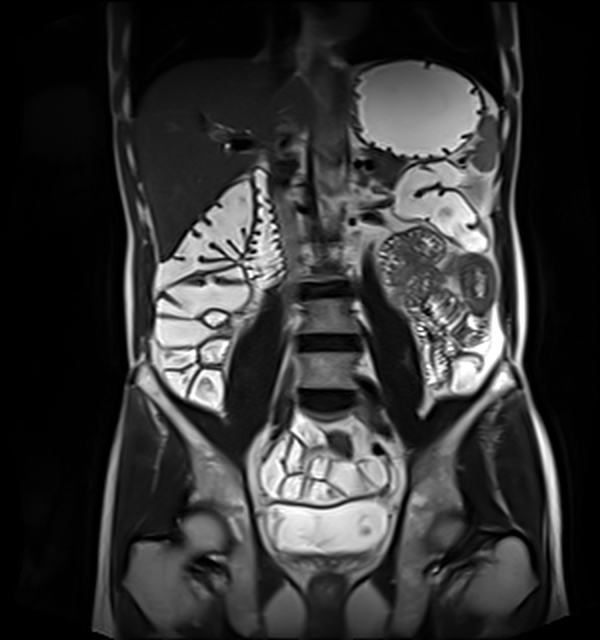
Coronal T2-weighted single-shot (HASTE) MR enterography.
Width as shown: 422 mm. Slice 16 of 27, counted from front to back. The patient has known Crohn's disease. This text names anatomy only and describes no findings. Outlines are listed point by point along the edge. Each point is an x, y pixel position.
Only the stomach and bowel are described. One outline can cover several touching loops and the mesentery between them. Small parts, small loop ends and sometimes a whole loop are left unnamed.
Seen on this image: the stomach to the left of the midline, the duodenum to the right of the midline, the small intestine on both sides of the midline, the cecum to the right of the midline, the ascending colon to the right of the midline, the descending colon to the left of the midline and the sigmoid colon.
{"stomach": "outline 398,58 421,58 451,66 469,76 481,90 485,100 481,125 459,151 447,157 426,157 412,163 378,151 358,139 354,131 352,101 356,74 370,64", "duodenum": "outline 254,166 263,166 269,172 269,191 287,258 285,279 277,287 265,291 252,291 242,277 240,267 240,258 254,227 256,186 250,175", "small intestine": "outline 206,310 225,310 231,326 231,341 221,366 223,401 219,409 200,407 188,401 162,383 156,373 160,367 158,352 164,346 199,348 214,335 214,330 200,321; outline 310,420 315,420 323,430 325,443 305,450 304,470 312,458 363,458 371,456 372,446 379,444 397,468 397,487 387,497 352,499 333,509 316,509 303,503 268,497 256,479 258,462 282,432 292,433 290,426 294,422 307,424; outline 418,224 431,226 468,254 483,254 491,262 495,274 489,347 481,355 471,351 456,353 449,360 445,383 437,389 424,383 420,342 414,335 410,316 402,305 400,292 384,283 376,259 378,246 386,236", "cecum": "outline 158,318 197,320 213,330 213,333 199,345 156,347 154,322", "ascending colon": "outline 240,172 247,172 255,186 253,227 237,260 241,277 253,292 249,303 243,313 231,317 225,309 206,309 199,321 171,317 158,317 154,321 158,264 174,253 192,224", "descending colon": "outline 426,158 447,158 465,170 461,193 479,214 489,236 485,253 468,253 429,223 402,221 388,211 396,178 412,164", "sigmoid colon": "outline 328,430 343,430 351,438 351,459 340,457 326,443 324,436; outline 460,352 477,354 483,360 481,385 467,395 450,393 446,387 450,360"}